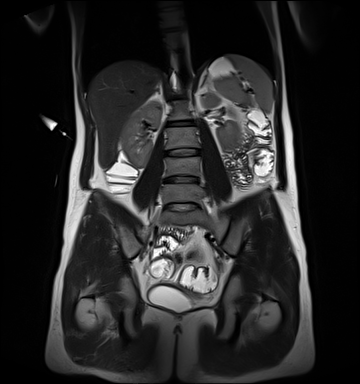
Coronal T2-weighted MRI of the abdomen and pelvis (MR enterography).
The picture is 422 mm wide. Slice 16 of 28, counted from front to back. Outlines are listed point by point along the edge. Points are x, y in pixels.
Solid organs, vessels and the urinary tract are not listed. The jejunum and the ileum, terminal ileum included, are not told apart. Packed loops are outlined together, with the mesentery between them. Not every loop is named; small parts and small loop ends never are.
The stomach is seen at outline (219, 56) (226, 56) (230, 59) (237, 69) (238, 73) (231, 77) (215, 80) (211, 79) (208, 75) (207, 68) (210, 63).
The small bowel appears in 2 parts: outline (165, 227) (179, 227) (185, 229) (188, 232) (187, 236) (189, 240) (179, 249) (175, 249) (158, 257) (151, 258) (151, 253) (155, 242) (163, 233) (162, 230); outline (243, 131) (249, 132) (257, 145) (257, 148) (250, 159) (253, 179) (245, 190) (237, 188) (232, 183) (222, 159) (222, 155) (225, 152) (232, 150) (240, 142).
The ascending colon is seen at outline (120, 150) (123, 151) (129, 163) (139, 171) (139, 175) (128, 192) (117, 194) (110, 191) (105, 179) (105, 171) (116, 160).
The descending colon lies at outline (253, 108) (259, 108) (263, 111) (270, 121) (272, 129) (271, 141) (268, 147) (274, 152) (273, 167) (263, 183) (257, 181) (257, 177) (252, 169) (253, 154) (258, 148) (258, 145) (254, 140) (252, 132) (246, 125) (246, 113).
The sigmoid colon occupies outline (192, 246) (200, 246) (207, 254) (203, 262) (193, 265) (211, 266) (218, 275) (218, 284) (213, 291) (202, 294) (193, 292) (193, 290) (181, 289) (184, 288) (175, 281) (174, 274) (169, 279) (158, 279) (151, 276) (148, 270) (151, 260) (165, 255) (171, 257) (173, 253) (185, 254) (187, 249).
The rectum lies at outline (157, 283) (175, 285) (182, 288) (181, 290) (198, 294) (191, 298) (193, 306) (182, 313) (175, 313) (153, 306) (148, 301) (146, 294) (148, 289).